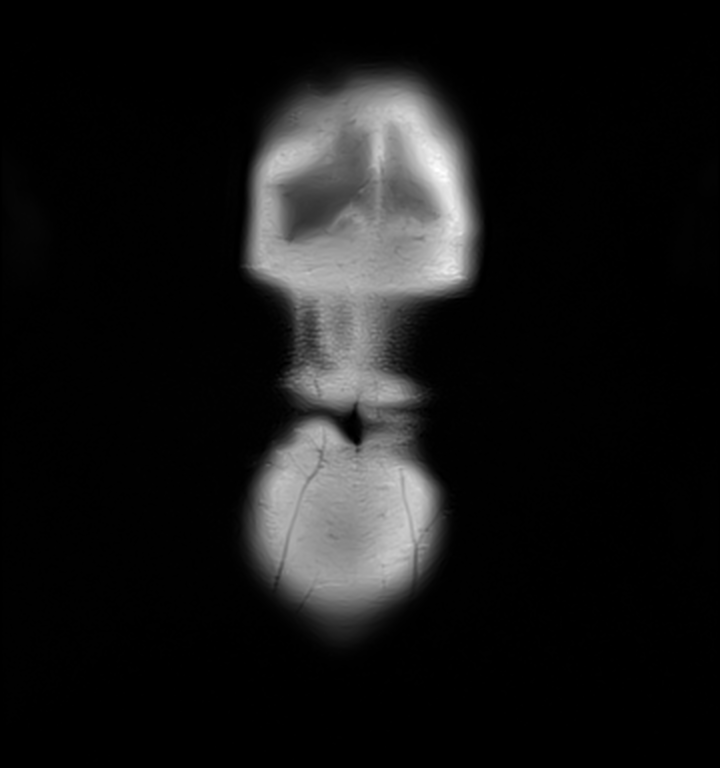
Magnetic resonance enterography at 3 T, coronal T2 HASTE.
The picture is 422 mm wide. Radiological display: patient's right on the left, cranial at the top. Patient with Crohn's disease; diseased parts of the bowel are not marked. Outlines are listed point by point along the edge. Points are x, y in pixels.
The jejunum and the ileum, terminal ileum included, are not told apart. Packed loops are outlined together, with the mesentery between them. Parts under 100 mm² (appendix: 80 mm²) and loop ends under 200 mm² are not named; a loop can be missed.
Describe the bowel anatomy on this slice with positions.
This image shows no part of the stomach, small intestine, colon or rectum.